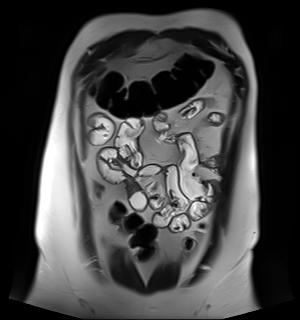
Coronal T2-weighted single-shot (HASTE) MR enterography: 4 images, anterior to posterior.
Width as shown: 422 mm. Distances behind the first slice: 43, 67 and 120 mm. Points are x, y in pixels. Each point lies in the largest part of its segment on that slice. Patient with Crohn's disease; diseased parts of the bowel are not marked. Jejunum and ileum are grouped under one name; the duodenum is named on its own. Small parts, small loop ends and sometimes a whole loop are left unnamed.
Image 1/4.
Small intestine (194, 205), transverse colon (168, 88), descending colon (200, 231), sigmoid colon (127, 223).
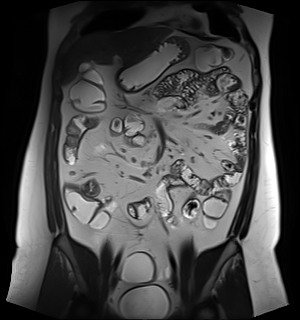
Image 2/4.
Stomach (133, 78), small intestine (228, 178), cecum (83, 210), ascending colon (68, 188), transverse colon (87, 95), descending colon (214, 207), sigmoid colon (139, 267).
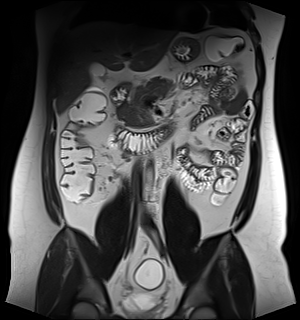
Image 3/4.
Stomach (185, 49), duodenum (137, 143), small intestine (184, 174), ascending colon (77, 183), transverse colon (217, 47), descending colon (227, 176), sigmoid colon (150, 275).
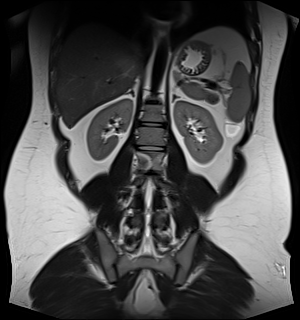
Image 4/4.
Stomach (195, 58), descending colon (231, 129), rectum (144, 299).
Summary: stomach on images 2, 3 and 4; duodenum on image 3; small intestine on images 1, 2 and 3; cecum on image 2; ascending colon on images 2 and 3; transverse colon on images 1, 2 and 3; descending colon on images 1, 2, 3 and 4; sigmoid colon on images 1, 2 and 3; rectum on image 4.